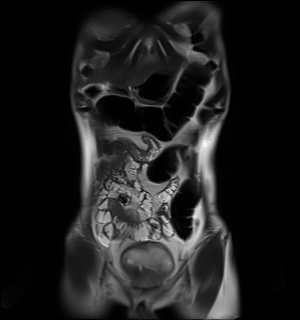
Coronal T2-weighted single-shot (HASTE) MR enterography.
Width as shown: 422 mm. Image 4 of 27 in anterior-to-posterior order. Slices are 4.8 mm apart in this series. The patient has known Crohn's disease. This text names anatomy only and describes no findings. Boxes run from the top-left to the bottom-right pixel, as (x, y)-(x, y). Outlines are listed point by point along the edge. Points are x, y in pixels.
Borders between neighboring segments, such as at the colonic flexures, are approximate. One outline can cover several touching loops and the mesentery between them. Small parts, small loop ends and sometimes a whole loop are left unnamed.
Stomach: outline (176, 64) (179, 64) (179, 69) (172, 88) (162, 104) (145, 104) (138, 101) (132, 95) (120, 94) (112, 90) (112, 86) (116, 85) (129, 87) (140, 84) (153, 72) (168, 70).
The small intestine is seen at outline (143, 135) (152, 137) (159, 144) (158, 151) (155, 155) (156, 157) (149, 163) (146, 172) (145, 169) (143, 169) (137, 174) (137, 178) (142, 188) (147, 191) (152, 197) (154, 211) (156, 211) (160, 206) (159, 201) (154, 196) (162, 190) (172, 178) (176, 176) (179, 178) (178, 187) (169, 203) (169, 219) (174, 230) (174, 234) (168, 238) (162, 237) (157, 241) (136, 241) (127, 237) (120, 236) (110, 240) (107, 245) (104, 245) (96, 232) (95, 214) (97, 207) (95, 187) (100, 162) (102, 159) (108, 158) (104, 154) (106, 141) (112, 142) (121, 138) (125, 138) (132, 141) (139, 148) (146, 150) (148, 145) (141, 138), excluding the area inside outline (126, 167) (127, 168) (127, 172) (128, 173) (129, 176) (130, 177) (129, 178) (128, 177) (128, 175) (127, 174) (127, 173) (126, 172) (126, 170) (125, 169) (126, 168), outline (131, 189) (133, 189) (134, 190) (136, 192) (134, 194) (133, 194) (132, 193) (132, 192) (130, 190), outline (111, 191) (116, 192) (117, 193) (117, 195) (115, 197) (111, 197) (110, 196) (109, 196) (109, 193) and outline (133, 196) (135, 197) (138, 206) (135, 209) (125, 208) (125, 207) (128, 206) (131, 203).
The transverse colon appears in 2 parts: box (84, 85)-(101, 98); outline (193, 62) (198, 63) (199, 66) (210, 75) (210, 82) (204, 88) (203, 99) (194, 107) (191, 118) (170, 140) (159, 140) (152, 134) (145, 131) (130, 131) (118, 126) (103, 125) (97, 120) (95, 106) (96, 101) (100, 97) (108, 94) (128, 97) (137, 105) (141, 106) (162, 107) (175, 90) (178, 79) (183, 71).
The descending colon lies at box (197, 97)-(215, 124).
The sigmoid colon lies in 2 separate regions: outline (172, 145) (184, 145) (186, 147) (183, 149) (183, 157) (186, 159) (188, 157) (189, 159) (183, 160) (181, 157) (180, 149) (176, 149) (175, 153) (178, 158) (179, 163) (175, 172) (166, 181) (158, 183) (151, 181) (147, 175) (150, 163) (158, 157) (160, 153) (166, 147); box (170, 170)-(199, 240).